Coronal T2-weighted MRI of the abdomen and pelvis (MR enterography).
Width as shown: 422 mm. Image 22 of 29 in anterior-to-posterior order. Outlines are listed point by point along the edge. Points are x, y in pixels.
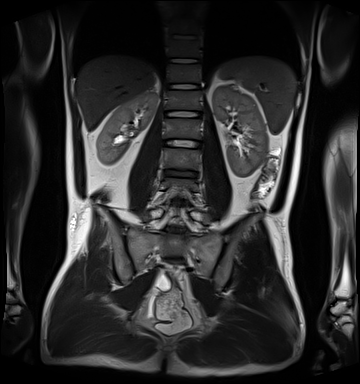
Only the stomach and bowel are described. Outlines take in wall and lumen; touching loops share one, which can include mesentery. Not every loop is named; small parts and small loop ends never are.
This slice shows the jejunum/ileum, the descending colon on the left side, the sigmoid colon and the rectum.
The jejunum/ileum is seen at outline (166, 271) (170, 279) (171, 287) (167, 291) (161, 291) (155, 286) (155, 280) (160, 273).
The descending colon occupies outline (277, 147) (281, 147) (282, 150) (275, 183) (265, 197) (251, 201) (249, 199) (249, 193) (261, 173) (261, 169) (266, 161) (267, 155) (271, 150).
The sigmoid colon occupies outline (167, 271) (168, 272) (169, 272) (169, 273) (170, 274) (170, 275) (174, 279) (175, 279) (176, 280) (176, 281) (177, 282) (177, 284) (178, 285) (178, 286) (176, 286) (174, 288) (173, 288) (172, 289) (171, 289) (169, 291) (168, 291) (169, 291) (171, 289) (171, 288) (172, 287) (172, 282) (171, 281) (171, 279) (170, 278) (170, 276) (169, 275) (169, 274) (167, 272).
The rectum occupies outline (176, 287) (179, 287) (181, 290) (184, 306) (193, 318) (193, 325) (190, 329) (174, 336) (165, 336) (153, 327) (156, 321) (153, 315) (153, 304) (157, 295) (169, 292).